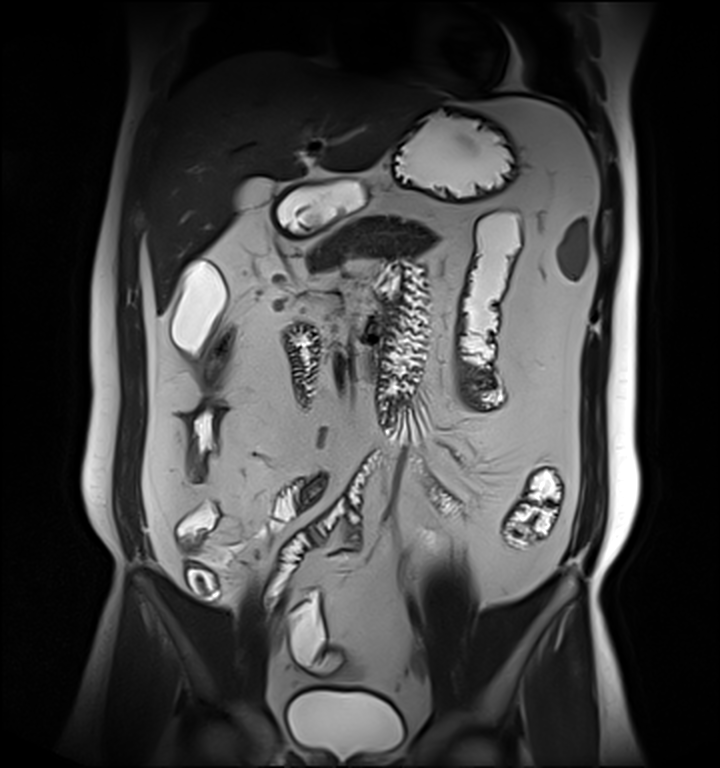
Coronal T2-weighted single-shot (HASTE) MR enterography.
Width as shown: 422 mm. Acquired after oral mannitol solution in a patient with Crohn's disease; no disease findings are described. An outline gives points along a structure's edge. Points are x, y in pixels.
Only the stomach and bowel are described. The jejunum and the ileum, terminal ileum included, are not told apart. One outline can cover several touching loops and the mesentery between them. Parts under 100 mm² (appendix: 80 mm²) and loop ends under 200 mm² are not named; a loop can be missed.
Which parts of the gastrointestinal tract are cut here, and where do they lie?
Stomach, 2 separate parts: outline (332, 178) (361, 180) (371, 192) (369, 203) (313, 237) (299, 241) (284, 237) (270, 219) (274, 196) (290, 184); outline (436, 108) (473, 110) (499, 122) (509, 132) (519, 156) (519, 175) (505, 191) (475, 203) (446, 203) (419, 191) (402, 189) (392, 179) (390, 158) (396, 146).
The duodenum lies at outline (388, 258) (397, 258) (401, 262) (401, 273) (395, 282) (396, 290) (399, 284) (395, 311) (389, 319) (382, 319) (378, 315) (372, 284).
The small bowel lies in 4 separate regions: outline (200, 500) (213, 500) (221, 508) (221, 523) (211, 537) (203, 540) (197, 552) (200, 558) (219, 560) (224, 546) (234, 540) (249, 544) (247, 549) (235, 554) (229, 565) (217, 570) (225, 582) (225, 591) (215, 603) (204, 601) (188, 589) (180, 575) (180, 564) (188, 554) (174, 541) (176, 524); outline (318, 470) (329, 472) (329, 483) (323, 497) (313, 507) (290, 521) (269, 541) (263, 537) (248, 537) (268, 519) (270, 502) (278, 488) (298, 476) (307, 476); outline (402, 256) (417, 258) (427, 266) (431, 292) (429, 357) (417, 388) (431, 421) (421, 443) (411, 451) (423, 454) (429, 475) (437, 478) (463, 502) (463, 513) (459, 517) (440, 515) (408, 461) (412, 452) (399, 447) (386, 449) (381, 467) (371, 474) (363, 490) (361, 551) (354, 553) (351, 559) (324, 557) (332, 548) (344, 545) (338, 537) (338, 523) (323, 547) (305, 554) (289, 580) (285, 601) (272, 609) (264, 603) (264, 586) (274, 569) (278, 548) (344, 491) (370, 450) (388, 445) (374, 409) (374, 352) (388, 320) (396, 311); outline (296, 320) (313, 324) (321, 334) (321, 361) (317, 370) (319, 397) (311, 411) (300, 409) (294, 399) (290, 366) (280, 343) (282, 328).
The cecum lies at outline (230, 324) (237, 326) (239, 339) (231, 346) (231, 369) (227, 370) (225, 384) (229, 407) (219, 422) (219, 449) (211, 456) (205, 479) (192, 481) (184, 465) (184, 426) (168, 414) (187, 410) (196, 403) (194, 376) (206, 350).
Ascending colon: outline (202, 256) (211, 258) (227, 276) (229, 299) (201, 363) (192, 365) (170, 341) (170, 312) (176, 299) (176, 278).
Descending colon, 2 separate parts: outline (500, 206) (521, 212) (525, 232) (525, 245) (501, 302) (499, 375) (509, 403) (499, 413) (470, 413) (458, 401) (450, 377) (454, 363) (454, 306) (472, 253) (472, 224) (482, 212); outline (540, 458) (553, 462) (563, 482) (557, 521) (553, 531) (535, 545) (508, 549) (500, 541) (500, 522) (526, 489) (528, 476).
The sigmoid colon occupies outline (312, 586) (321, 588) (325, 594) (323, 613) (329, 634) (327, 639) (330, 644) (343, 648) (349, 663) (361, 670) (357, 679) (316, 679) (296, 667) (290, 659) (288, 612).